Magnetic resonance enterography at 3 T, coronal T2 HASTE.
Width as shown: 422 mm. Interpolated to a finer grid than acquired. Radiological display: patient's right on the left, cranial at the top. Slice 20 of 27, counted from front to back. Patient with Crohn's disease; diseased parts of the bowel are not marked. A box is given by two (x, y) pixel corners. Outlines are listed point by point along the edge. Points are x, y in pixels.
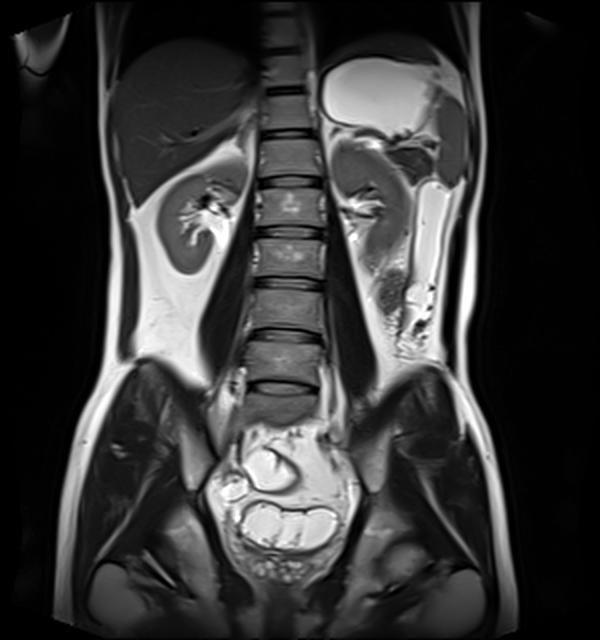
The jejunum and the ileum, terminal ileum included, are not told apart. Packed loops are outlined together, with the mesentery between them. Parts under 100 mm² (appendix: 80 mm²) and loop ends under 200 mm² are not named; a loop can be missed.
The slice passes through the stomach on the patient's left, the small bowel on both sides of the midline, the descending colon on the patient's left and the sigmoid colon on both sides of the midline.
{"stomach": "box (318, 54)-(437, 139)", "small bowel": "box (218, 470)-(251, 523); outline (370, 262) (380, 268) (401, 264) (407, 270) (401, 290) (401, 319) (395, 337) (388, 335) (384, 318) (376, 307) (374, 276) (368, 269)", "descending colon": "outline (428, 178) (441, 180) (453, 192) (453, 199) (445, 224) (435, 305) (427, 326) (427, 345) (406, 359) (398, 355) (396, 332) (402, 319) (402, 292) (408, 275) (408, 252) (414, 231) (416, 188)", "sigmoid colon": "box (238, 500)-(341, 555); box (242, 446)-(301, 495)"}